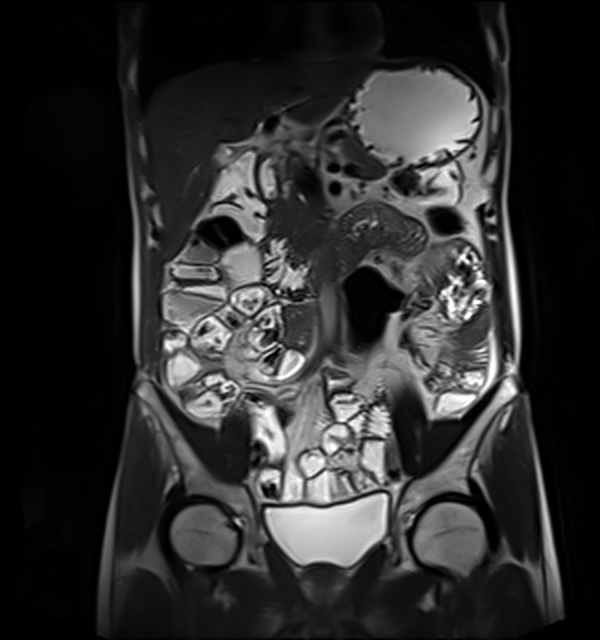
Bowel MRI (enterography), T2-weighted, coronal plane.
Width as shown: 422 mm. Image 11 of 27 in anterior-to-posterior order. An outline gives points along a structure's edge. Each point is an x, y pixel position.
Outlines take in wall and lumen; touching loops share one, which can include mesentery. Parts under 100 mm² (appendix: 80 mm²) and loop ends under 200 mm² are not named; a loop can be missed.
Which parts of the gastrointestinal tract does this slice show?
Seen on this image: the stomach, the duodenum on both sides of the midline, the jejunum/ileum on both sides of the midline, the ascending colon on the patient's right, the transverse colon on the patient's right, the descending colon on the patient's left and the sigmoid colon.
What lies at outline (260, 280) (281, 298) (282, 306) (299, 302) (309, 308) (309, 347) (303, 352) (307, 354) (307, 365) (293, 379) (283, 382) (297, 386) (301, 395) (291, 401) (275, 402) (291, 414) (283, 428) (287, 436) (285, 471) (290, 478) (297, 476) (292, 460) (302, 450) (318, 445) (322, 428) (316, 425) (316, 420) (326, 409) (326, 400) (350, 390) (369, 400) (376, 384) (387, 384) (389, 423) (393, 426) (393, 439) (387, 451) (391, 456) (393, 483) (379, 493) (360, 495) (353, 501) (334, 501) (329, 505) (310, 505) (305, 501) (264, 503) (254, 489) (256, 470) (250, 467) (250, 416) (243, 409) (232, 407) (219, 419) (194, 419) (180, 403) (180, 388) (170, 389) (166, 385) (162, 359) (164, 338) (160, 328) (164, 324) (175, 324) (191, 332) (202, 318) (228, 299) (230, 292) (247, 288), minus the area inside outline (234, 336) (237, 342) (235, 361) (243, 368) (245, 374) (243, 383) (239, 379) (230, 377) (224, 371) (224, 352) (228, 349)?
Jejunum/ileum.
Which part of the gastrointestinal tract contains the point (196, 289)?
Ascending colon.
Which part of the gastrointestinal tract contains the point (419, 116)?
Stomach.
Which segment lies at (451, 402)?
Sigmoid colon.
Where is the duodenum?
Outline (258, 154) (267, 154) (273, 158) (281, 178) (281, 195) (269, 205) (258, 185); outline (364, 202) (379, 206) (381, 227) (367, 240) (363, 259) (339, 283) (324, 285) (317, 297) (310, 297) (307, 301) (292, 301) (278, 297) (262, 281) (260, 246) (264, 238) (272, 234) (287, 236) (295, 257) (307, 260) (308, 252) (323, 246) (338, 229) (338, 218) (346, 210).